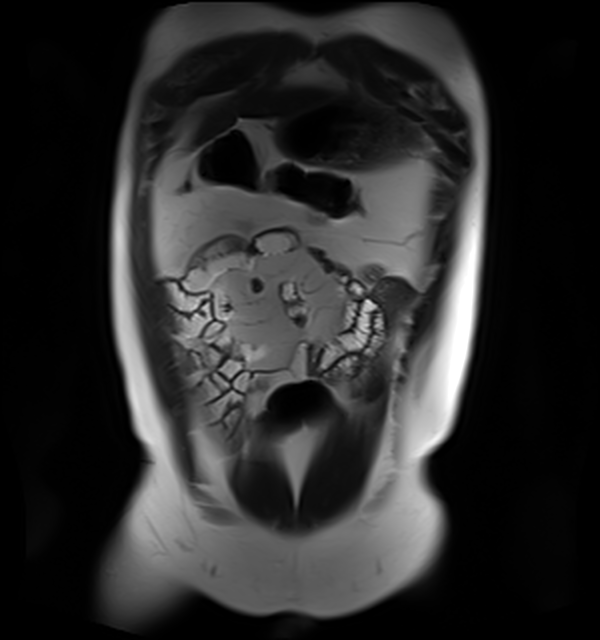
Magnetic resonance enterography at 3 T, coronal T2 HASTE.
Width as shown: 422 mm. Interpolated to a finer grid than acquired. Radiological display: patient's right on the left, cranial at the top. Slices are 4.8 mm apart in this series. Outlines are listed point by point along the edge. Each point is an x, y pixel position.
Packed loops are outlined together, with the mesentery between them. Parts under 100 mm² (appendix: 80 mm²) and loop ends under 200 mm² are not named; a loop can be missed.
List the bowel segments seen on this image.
This slice shows the stomach, the small bowel on both sides of the midline, the transverse colon on both sides of the midline and the sigmoid colon.
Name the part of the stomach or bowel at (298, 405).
Sigmoid colon.
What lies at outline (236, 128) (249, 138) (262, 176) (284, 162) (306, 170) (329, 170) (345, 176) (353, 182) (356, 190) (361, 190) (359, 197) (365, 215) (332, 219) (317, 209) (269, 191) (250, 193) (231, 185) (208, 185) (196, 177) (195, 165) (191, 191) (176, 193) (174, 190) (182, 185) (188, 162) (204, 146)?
Transverse colon.
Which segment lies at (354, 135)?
Stomach.
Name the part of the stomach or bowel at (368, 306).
Small bowel.